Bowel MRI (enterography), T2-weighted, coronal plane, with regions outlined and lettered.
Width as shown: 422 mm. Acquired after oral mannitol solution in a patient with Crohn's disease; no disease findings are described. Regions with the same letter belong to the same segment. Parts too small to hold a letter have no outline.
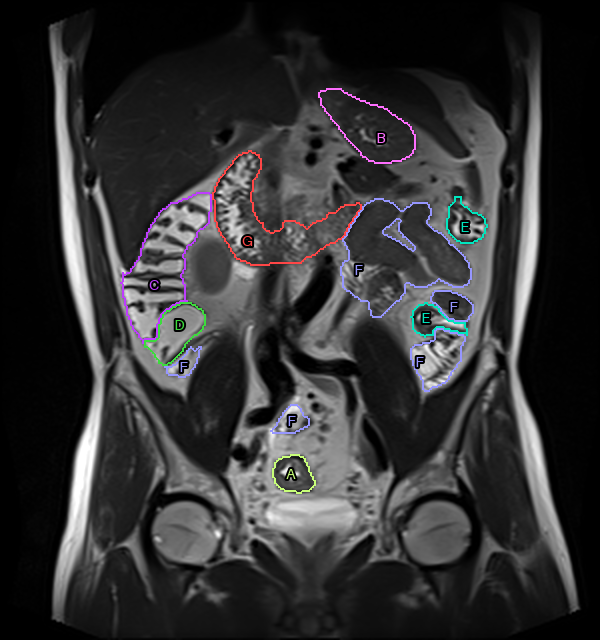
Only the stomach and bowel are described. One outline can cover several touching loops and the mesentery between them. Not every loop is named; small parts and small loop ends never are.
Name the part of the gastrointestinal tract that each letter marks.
A: sigmoid colon
B: stomach
C: ascending colon
D: cecum
E: descending colon
F: small intestine
G: duodenum